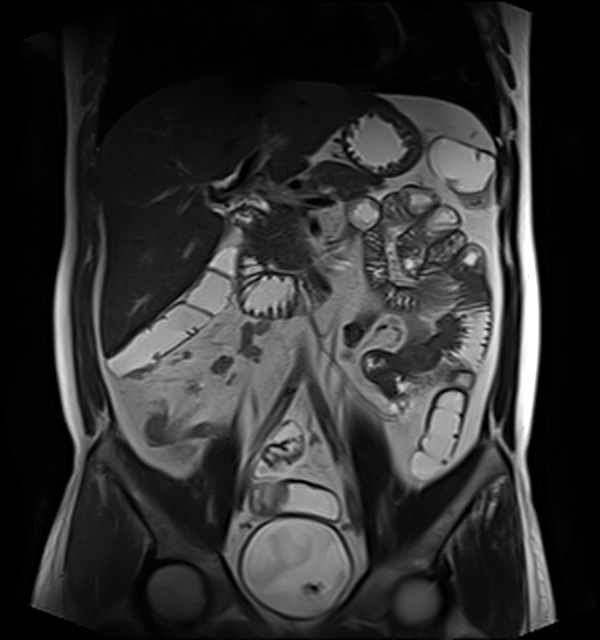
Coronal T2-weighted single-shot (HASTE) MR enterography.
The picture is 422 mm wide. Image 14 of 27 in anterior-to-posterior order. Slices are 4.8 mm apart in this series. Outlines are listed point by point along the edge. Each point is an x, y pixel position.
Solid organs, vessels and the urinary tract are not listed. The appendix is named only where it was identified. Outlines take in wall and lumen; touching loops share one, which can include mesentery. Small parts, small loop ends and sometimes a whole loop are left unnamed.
This slice shows the stomach on the left side, the duodenum, the small intestine on both sides, the appendix on the right side, the cecum on the right side, the ascending colon on the right side, the descending colon on the left side and the sigmoid colon on both sides.
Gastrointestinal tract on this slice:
- Stomach: outline 378,100 395,106 421,134 421,157 401,175 382,177 364,171 346,157 340,143 344,126
- Duodenum: outline 244,202 261,208 261,215 249,230 247,239 240,243 232,231 228,216; outline 244,248 257,254 270,270 298,276 321,276 331,286 331,295 313,311 289,319 260,319 242,313 236,299 236,266 240,250
- Small intestine: outline 160,412 163,412 169,420 173,443 171,439 158,437 152,431 152,424 148,416; outline 288,418 295,420 305,430 307,441 303,455 271,477 254,479 254,458 264,449 268,434 282,420; outline 368,312 375,314 373,325 355,347 348,347 344,343 342,328 360,314; outline 406,184 431,188 444,204 459,212 459,227 467,239 483,248 491,288 493,329 487,353 477,367 456,369 447,381 416,393 401,415 388,415 386,398 360,369 362,354 372,348 397,352 416,332 433,332 434,322 444,310 394,313 384,309 366,281 362,269 362,234 350,225 348,210 362,196 383,196, excluding the area inside outline 390,254 395,256 395,259 399,264 399,269 403,272 403,275 406,278 411,280 411,283 404,285 403,283 394,281 390,277 390,260 388,259
- Appendix: outline 146,424 151,424 151,431 154,436 171,440 171,443 158,443 157,445 152,445 148,439; outline 200,422 209,424 211,431 206,431 203,435 192,435 192,428
- Cecum: outline 112,354 119,354 131,366 131,377 118,379 106,369 104,360
- Ascending colon: outline 230,244 239,246 239,259 233,274 235,293 229,305 191,339 168,353 151,373 132,377 132,366 118,352 140,328 149,324 200,279 220,246
- Descending colon: outline 456,370 471,370 475,374 475,383 469,392 469,405 459,436 461,443 457,444 451,457 440,457 428,453 416,440 422,435 434,394 448,385; outline 450,138 489,150 495,156 497,167 485,205 464,205 448,184 432,173 428,165 428,150 436,146 428,144 441,144
- Sigmoid colon: outline 286,478 307,480 333,490 341,504 341,517 337,521 328,521 301,513 256,515 250,511 248,502 252,488 275,484; outline 418,444 432,456 451,458 429,479 414,477 408,467 410,454